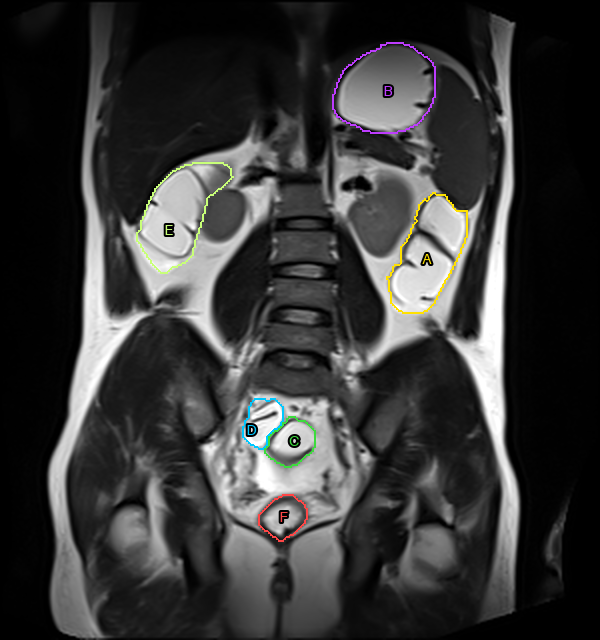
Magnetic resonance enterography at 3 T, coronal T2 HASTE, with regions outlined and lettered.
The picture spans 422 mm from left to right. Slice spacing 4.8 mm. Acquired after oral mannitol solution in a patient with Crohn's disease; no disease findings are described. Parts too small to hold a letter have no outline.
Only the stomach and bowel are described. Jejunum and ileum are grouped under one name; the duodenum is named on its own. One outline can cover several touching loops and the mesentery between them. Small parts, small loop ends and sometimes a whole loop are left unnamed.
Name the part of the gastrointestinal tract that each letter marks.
A: descending colon
B: stomach
C: sigmoid colon
D: small intestine (jejunum and ileum)
E: ascending colon
F: rectum